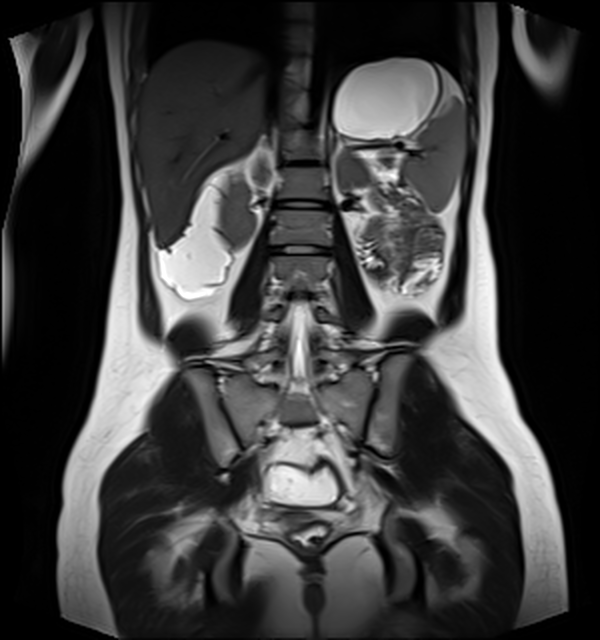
Bowel MRI (enterography), T2-weighted, coronal plane.
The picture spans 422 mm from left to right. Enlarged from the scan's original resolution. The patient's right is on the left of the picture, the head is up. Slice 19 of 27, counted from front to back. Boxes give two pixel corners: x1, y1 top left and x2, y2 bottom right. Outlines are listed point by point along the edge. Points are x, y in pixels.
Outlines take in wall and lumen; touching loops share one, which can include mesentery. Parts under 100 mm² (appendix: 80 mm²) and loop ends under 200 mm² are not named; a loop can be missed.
The stomach lies at box x1=330 y1=56 x2=441 y2=141.
The small intestine occupies outline 380,192 400,212 419,224 419,231 413,236 413,251 401,271 395,274 395,283 383,287 364,271 356,253 358,238 366,231 368,222 380,217.
The ascending colon lies at outline 214,178 223,182 219,231 233,261 227,279 209,297 184,301 160,281 156,271 156,250 165,248 180,235 200,190 204,184 211,184.
Descending colon: outline 392,166 399,172 405,187 427,206 427,211 435,216 445,232 441,271 427,291 417,297 402,295 396,288 400,272 414,251 414,236 420,231 420,224 400,211 389,197 384,197 370,177 374,168.
Sigmoid colon: box x1=256 y1=454 x2=347 y2=511.
Rectum: box x1=286 y1=520 x2=333 y2=551.